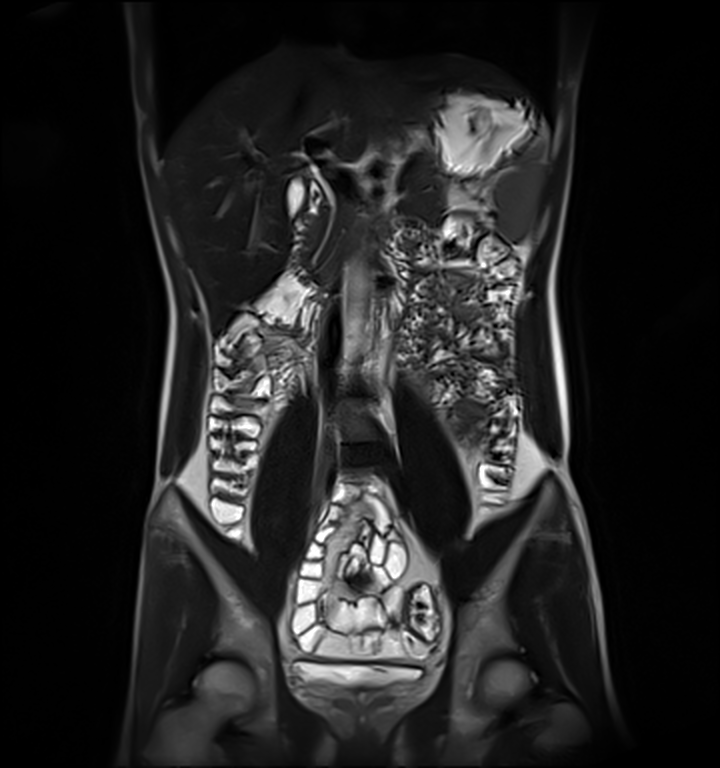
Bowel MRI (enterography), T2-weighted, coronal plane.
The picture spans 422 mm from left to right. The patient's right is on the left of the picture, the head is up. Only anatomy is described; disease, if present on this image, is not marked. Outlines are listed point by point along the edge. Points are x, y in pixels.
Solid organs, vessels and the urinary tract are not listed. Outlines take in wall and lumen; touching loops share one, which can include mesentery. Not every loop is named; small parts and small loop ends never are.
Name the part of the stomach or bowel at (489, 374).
Small intestine (jejunum and ileum).
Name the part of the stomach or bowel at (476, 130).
Stomach.
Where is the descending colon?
Outline 482,224 493,228 509,242 519,258 521,269 515,280 511,303 500,299 492,274 474,259 478,238 484,231; outline 510,396 521,402 513,464 515,471 507,501 501,507 488,507 482,503 476,466 484,459 484,450 494,437 492,422.
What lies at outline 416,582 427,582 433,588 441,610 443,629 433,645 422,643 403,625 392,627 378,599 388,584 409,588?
Sigmoid colon.
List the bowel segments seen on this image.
This slice shows the stomach to the left of the midline, the duodenum on both sides of the midline, the small intestine (jejunum and ileum) on both sides of the midline, the cecum to the right of the midline, the ascending colon to the right of the midline, the transverse colon to the left of the midline, the descending colon to the left of the midline and the sigmoid colon.